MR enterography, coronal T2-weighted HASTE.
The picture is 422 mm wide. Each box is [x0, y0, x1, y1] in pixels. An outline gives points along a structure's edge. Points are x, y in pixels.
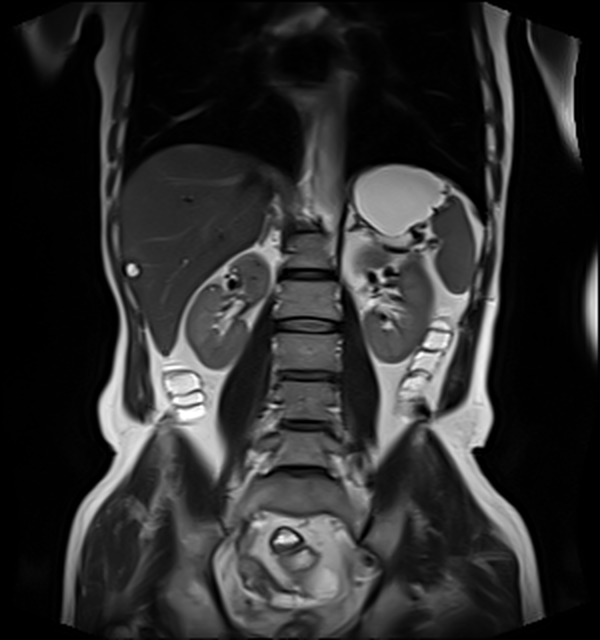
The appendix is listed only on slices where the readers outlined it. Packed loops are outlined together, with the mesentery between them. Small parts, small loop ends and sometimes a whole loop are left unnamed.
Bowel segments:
- Stomach: box [352, 162, 447, 237]
- Small intestine (jejunum and ileum): outline 240,556 253,556 263,562 278,584 286,588 301,586 304,592 327,598 329,601 325,605 316,605 309,611 270,609 260,599 259,593 246,591 236,577 238,574 232,566
- Ascending colon: box [160, 364, 205, 423]
- Descending colon: outline 440,300 445,300 449,306 453,339 423,393 407,413 396,417 392,413 398,403 396,386 414,352 420,347 428,324 436,315 436,306
- Sigmoid colon: outline 278,526 289,526 299,532 305,543 319,554 317,567 329,568 339,576 341,589 337,597 328,599 304,591 294,581 294,574 280,565 278,556 268,547 268,538
- Rectum: box [276, 610, 323, 639]